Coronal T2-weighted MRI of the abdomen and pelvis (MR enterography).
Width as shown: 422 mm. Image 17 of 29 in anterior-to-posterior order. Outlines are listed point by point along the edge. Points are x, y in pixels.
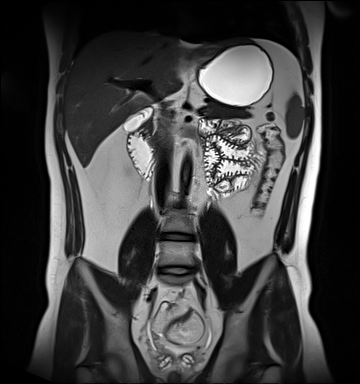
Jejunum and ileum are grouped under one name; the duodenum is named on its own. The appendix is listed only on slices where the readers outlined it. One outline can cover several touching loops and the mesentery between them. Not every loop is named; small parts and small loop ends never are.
Seen on this image: the stomach to the left of the midline, the duodenum on both sides of the midline, the small intestine (jejunum and ileum) to the left of the midline, the descending colon to the left of the midline, the sigmoid colon and the rectum.
The stomach lies at outline 249,41 254,41 261,46 267,52 272,62 273,78 268,90 260,100 248,106 229,105 207,95 196,79 198,67 221,49.
Duodenum, 2 separate parts: outline 147,105 154,107 154,113 152,117 139,127 145,129 149,133 147,144 153,148 156,156 155,169 149,181 145,181 133,167 132,160 127,154 125,147 127,135 122,130 122,122 133,112; outline 206,116 208,116 210,119 220,117 221,121 214,134 208,137 202,137 197,134 198,119.
The small intestine (jejunum and ileum) lies at outline 223,119 236,119 239,122 239,125 249,126 252,130 252,139 255,143 254,151 258,151 259,146 262,147 265,159 259,171 257,173 252,173 251,181 246,189 234,193 227,198 212,200 206,192 208,185 207,176 202,164 203,147 200,137 205,139 214,135.
The descending colon occupies outline 267,122 275,123 280,129 280,134 285,146 285,158 272,188 266,212 262,218 256,218 249,213 249,205 260,180 263,163 266,159 266,151 255,127.
Sigmoid colon, 2 separate parts: outline 165,300 175,302 176,305 163,312 161,323 157,326 156,329 154,329 152,319 160,304; outline 189,307 200,315 205,324 205,331 197,342 175,344 163,336 160,337 158,335 159,332 164,331 165,326 171,320 183,315.
The rectum occupies outline 170,371 177,371 181,375 180,383 170,383 167,381.